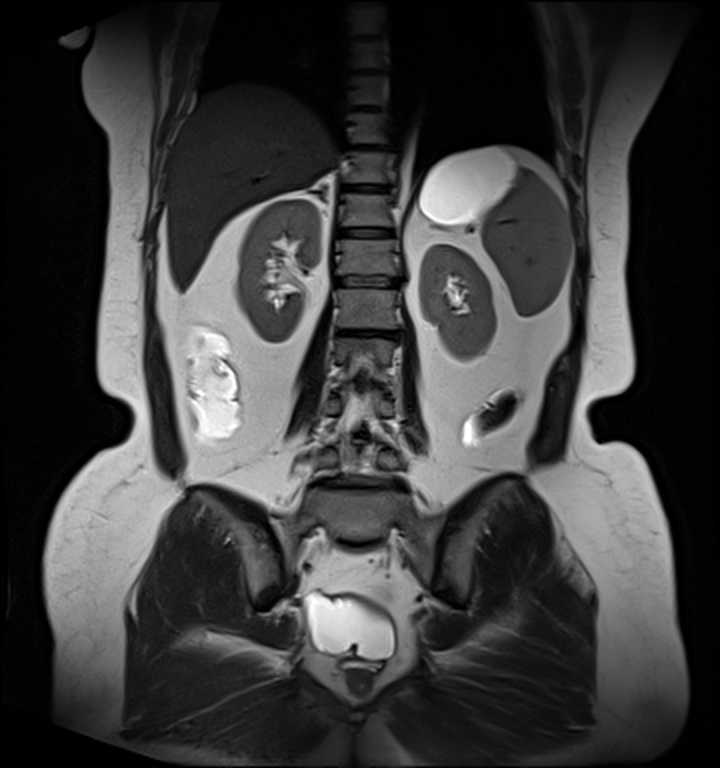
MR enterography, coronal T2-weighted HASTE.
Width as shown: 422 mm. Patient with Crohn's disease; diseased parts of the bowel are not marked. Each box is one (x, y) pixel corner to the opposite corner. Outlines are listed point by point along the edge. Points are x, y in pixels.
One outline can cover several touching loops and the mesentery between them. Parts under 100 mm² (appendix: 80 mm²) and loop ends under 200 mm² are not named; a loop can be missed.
This slice shows the stomach on the patient's left, the ascending colon on the patient's right, the descending colon on the patient's left, the sigmoid colon and the rectum.
The stomach is seen at box (416, 144) to (521, 225).
The ascending colon lies at box (186, 324) to (241, 441).
The descending colon lies at outline 500,386 513,386 523,394 513,421 473,445 462,445 462,424 482,407 490,390.
The sigmoid colon lies at outline 308,590 363,594 375,602 377,609 363,626 357,643 343,657 328,657 312,647 302,609.
The rectum is seen at outline 378,608 385,610 395,624 395,655 386,659 379,671 371,672 369,691 356,695 346,687 348,670 338,669 338,664 350,655 350,648 358,643 364,626.